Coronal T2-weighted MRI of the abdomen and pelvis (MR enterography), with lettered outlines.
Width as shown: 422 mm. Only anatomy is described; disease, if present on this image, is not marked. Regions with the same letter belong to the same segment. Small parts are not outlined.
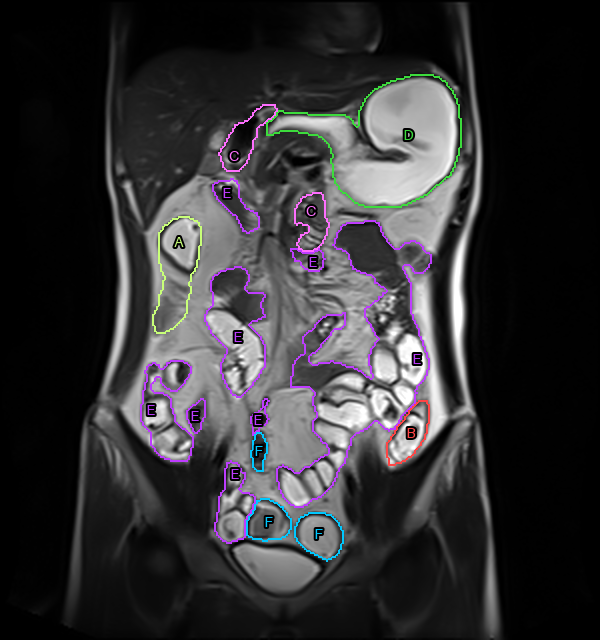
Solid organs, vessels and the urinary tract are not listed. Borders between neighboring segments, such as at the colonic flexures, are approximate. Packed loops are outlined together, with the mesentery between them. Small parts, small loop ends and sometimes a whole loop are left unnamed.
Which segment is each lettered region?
A: ascending colon
B: descending colon
C: duodenum
D: stomach
E: small intestine
F: sigmoid colon